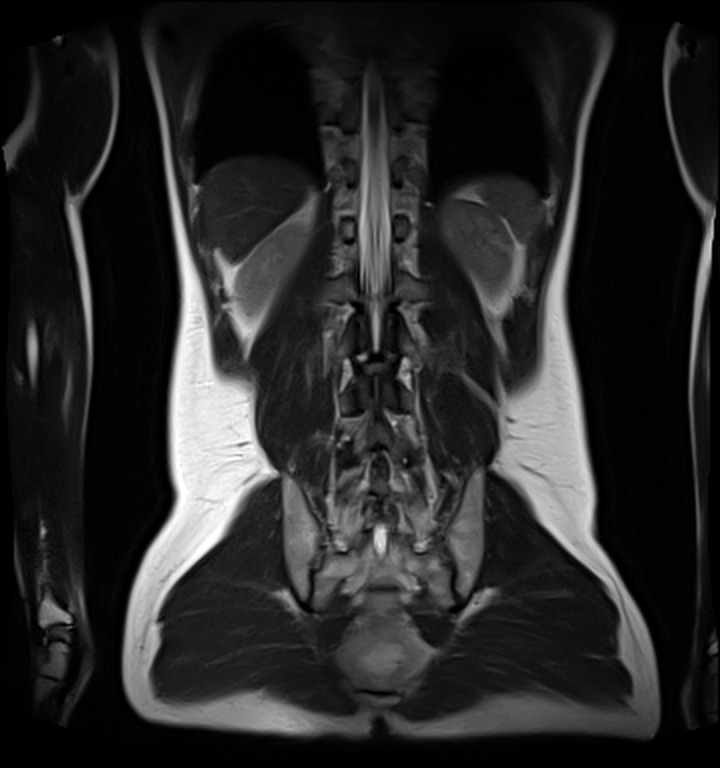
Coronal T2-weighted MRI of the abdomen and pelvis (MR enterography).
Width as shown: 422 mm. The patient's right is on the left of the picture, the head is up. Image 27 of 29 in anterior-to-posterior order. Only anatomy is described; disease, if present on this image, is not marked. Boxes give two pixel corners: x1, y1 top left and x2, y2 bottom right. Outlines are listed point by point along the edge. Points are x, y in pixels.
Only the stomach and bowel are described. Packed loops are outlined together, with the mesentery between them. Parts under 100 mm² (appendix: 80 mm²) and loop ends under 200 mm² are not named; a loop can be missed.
The rectum occupies box x1=358 y1=640 x2=405 y2=679.